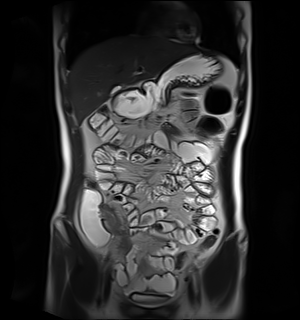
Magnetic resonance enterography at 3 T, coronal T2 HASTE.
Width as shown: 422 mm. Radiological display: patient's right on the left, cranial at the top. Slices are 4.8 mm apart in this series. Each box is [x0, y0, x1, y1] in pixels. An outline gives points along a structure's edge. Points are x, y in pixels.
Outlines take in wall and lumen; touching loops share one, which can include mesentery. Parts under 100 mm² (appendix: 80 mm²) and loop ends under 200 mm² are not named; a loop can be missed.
The stomach occupies outline 192,52 203,52 219,59 223,66 220,77 203,88 192,89 186,87 176,87 171,91 169,105 167,107 160,107 157,111 149,116 133,120 120,117 113,113 111,108 111,99 118,91 128,87 138,87 143,81 147,79 154,79 170,63 172,63 181,56.
Small bowel, 2 separate parts: outline 150,143 166,151 167,149 171,150 176,159 182,164 200,161 204,166 211,166 215,171 214,177 210,184 214,193 208,199 215,206 215,215 217,219 216,224 206,238 189,245 176,243 179,247 173,255 174,267 170,271 172,274 175,276 177,275 178,277 178,288 175,296 155,293 146,289 139,294 128,296 124,293 124,287 120,287 110,280 104,267 104,260 109,254 111,234 104,228 102,219 98,216 100,210 98,206 101,203 106,203 112,208 119,220 120,225 127,233 128,221 123,210 123,205 110,199 101,191 94,174 96,164 92,159 92,152 101,144 107,144 116,148 123,148 128,151 132,151, excluding the area inside outline 167,155 170,155 172,160 169,171 165,172 159,181 153,185 150,184 146,180 138,183 134,183 129,180 118,180 118,177 113,172 119,171 123,172 127,169 123,165 115,163 118,161 124,161 134,165 140,165 158,162, outline 181,189 182,189 182,191 184,193 181,208 185,212 192,212 191,222 188,225 177,218 165,217 167,214 167,209 164,206 150,208 144,210 140,214 137,206 138,198 132,197 135,193 145,193 147,200 153,204 158,204 163,202 166,203 173,196 178,193 and outline 147,229 148,229 150,234 166,239 166,243 162,244 153,254 147,256 148,261 152,266 158,267 166,272 153,272 152,275 148,275 148,278 145,278 141,275 137,276 136,274 139,269 139,263 137,260 140,256 141,250 137,244 132,243 130,237 138,231 146,231; box [160, 122, 181, 135].
The cecum lies at outline 79,206 95,206 99,209 97,216 101,219 103,228 110,234 110,239 105,246 101,248 94,247 85,237 85,235 81,232 77,216 77,209.
Ascending colon: box [77, 178, 103, 206].
Transverse colon: outline 213,84 220,84 229,88 232,101 228,113 224,115 211,115 222,122 224,130 217,135 222,145 221,153 211,164 208,165 204,164 198,159 188,163 182,163 171,149 166,149 155,143 150,142 132,150 102,143 98,135 90,130 86,125 86,120 102,105 105,104 108,107 108,113 113,123 126,134 134,133 138,138 144,139 155,131 160,131 161,129 169,139 176,143 182,140 197,140 199,137 196,134 192,134 186,128 179,116 180,108 177,96 184,98 185,96 181,94 182,92 199,94 198,97 196,98 199,101 199,107 203,112 208,114 204,107 204,94.
The sigmoid colon lies in 2 separate regions: box [173, 250, 186, 270]; outline 216,228 220,231 217,236 217,241 214,245 208,249 199,248 199,245 212,234 214,229.